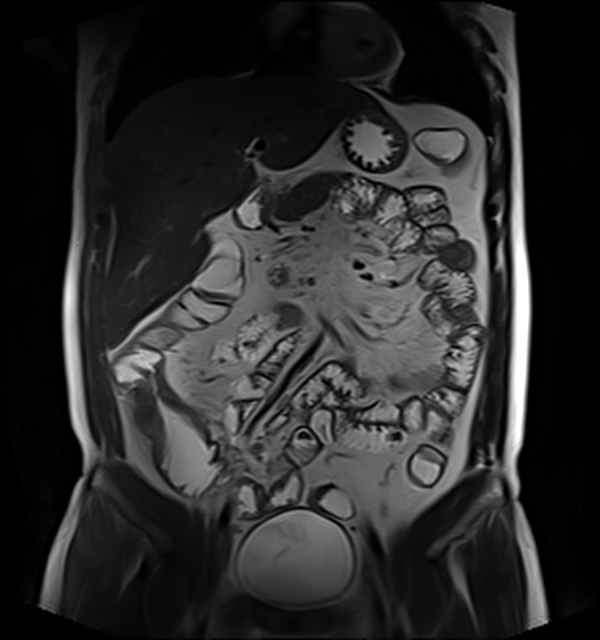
Bowel MRI (enterography), T2-weighted, coronal plane.
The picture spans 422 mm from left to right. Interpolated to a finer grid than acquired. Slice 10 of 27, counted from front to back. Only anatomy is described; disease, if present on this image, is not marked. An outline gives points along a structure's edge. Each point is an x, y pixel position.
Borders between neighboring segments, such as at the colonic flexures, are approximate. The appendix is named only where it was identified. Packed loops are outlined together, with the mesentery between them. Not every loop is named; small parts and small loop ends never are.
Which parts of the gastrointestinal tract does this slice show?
Seen on this image: the stomach to the left of the midline, the duodenum to the right of the midline, the small bowel on both sides of the midline, the appendix to the right of the midline, the cecum to the right of the midline, the ascending colon to the right of the midline, the transverse colon to the left of the midline, the descending colon to the left of the midline and the sigmoid colon.
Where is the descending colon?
Outline (440, 424) (453, 424) (454, 428) (459, 428) (451, 455) (440, 453) (431, 443) (422, 443) (426, 441) (424, 438) (432, 428) (439, 428).
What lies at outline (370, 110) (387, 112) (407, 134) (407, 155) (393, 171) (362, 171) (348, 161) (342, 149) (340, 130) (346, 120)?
Stomach.
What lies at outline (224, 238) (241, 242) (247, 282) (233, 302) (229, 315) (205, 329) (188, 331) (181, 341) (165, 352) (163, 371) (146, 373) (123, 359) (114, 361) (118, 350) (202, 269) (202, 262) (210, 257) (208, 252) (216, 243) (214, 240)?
Ascending colon.
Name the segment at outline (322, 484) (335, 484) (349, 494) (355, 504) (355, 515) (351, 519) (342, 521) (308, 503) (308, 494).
Sigmoid colon.